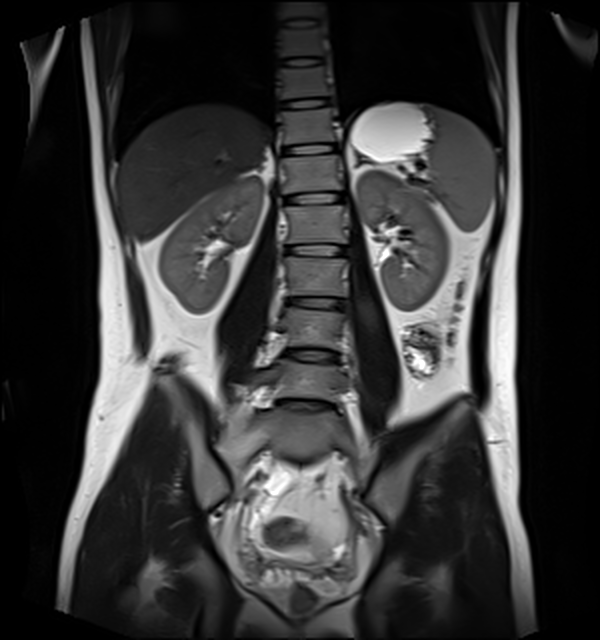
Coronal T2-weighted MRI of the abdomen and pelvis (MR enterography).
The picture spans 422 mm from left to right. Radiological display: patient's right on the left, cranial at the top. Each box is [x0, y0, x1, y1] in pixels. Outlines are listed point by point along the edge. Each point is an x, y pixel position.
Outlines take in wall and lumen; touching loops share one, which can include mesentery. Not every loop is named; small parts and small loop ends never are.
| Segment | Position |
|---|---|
| stomach | box [348, 100, 433, 165] |
| small intestine | outline 276,462 291,470 291,479 287,487 277,494 271,513 267,517 262,515 252,525 254,510 260,507 260,502 266,495 264,486 272,475; box [402, 318, 441, 383] |
| sigmoid colon | box [262, 516, 309, 551] |
| rectum | box [288, 578, 321, 619] |